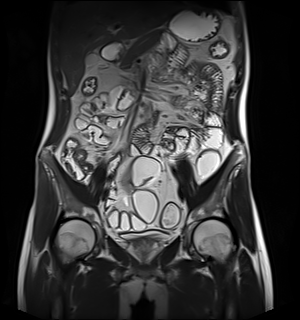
Coronal T2-weighted MRI of the abdomen and pelvis (MR enterography).
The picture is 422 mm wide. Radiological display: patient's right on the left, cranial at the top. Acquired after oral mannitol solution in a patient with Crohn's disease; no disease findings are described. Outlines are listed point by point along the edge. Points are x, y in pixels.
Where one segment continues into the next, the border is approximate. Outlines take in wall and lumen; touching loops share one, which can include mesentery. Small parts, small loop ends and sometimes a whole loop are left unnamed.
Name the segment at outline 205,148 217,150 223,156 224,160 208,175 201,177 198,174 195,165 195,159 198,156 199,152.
Descending colon.
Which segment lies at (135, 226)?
Small intestine.
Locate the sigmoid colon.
Outline 140,156 147,156 156,159 161,163 159,175 152,182 142,187 153,192 159,203 154,220 148,224 137,217 133,208 131,195 121,185 123,175 128,170 132,160; outline 168,202 174,202 181,209 180,221 173,229 164,229 159,226 159,216 163,207.
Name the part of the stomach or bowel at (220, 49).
Transverse colon.
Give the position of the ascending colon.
Outline 68,137 74,137 77,139 79,146 71,154 65,154 62,157 62,160 61,160 60,152; outline 90,75 96,76 98,84 93,95 85,96 81,93 82,81.
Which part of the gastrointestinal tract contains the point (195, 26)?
Stomach.
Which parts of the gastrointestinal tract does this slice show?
Seen on this image: the stomach on both sides of the midline, the small intestine on both sides of the midline, the cecum to the right of the midline, the ascending colon to the right of the midline, the transverse colon to the left of the midline, the descending colon to the left of the midline and the sigmoid colon on both sides of the midline.